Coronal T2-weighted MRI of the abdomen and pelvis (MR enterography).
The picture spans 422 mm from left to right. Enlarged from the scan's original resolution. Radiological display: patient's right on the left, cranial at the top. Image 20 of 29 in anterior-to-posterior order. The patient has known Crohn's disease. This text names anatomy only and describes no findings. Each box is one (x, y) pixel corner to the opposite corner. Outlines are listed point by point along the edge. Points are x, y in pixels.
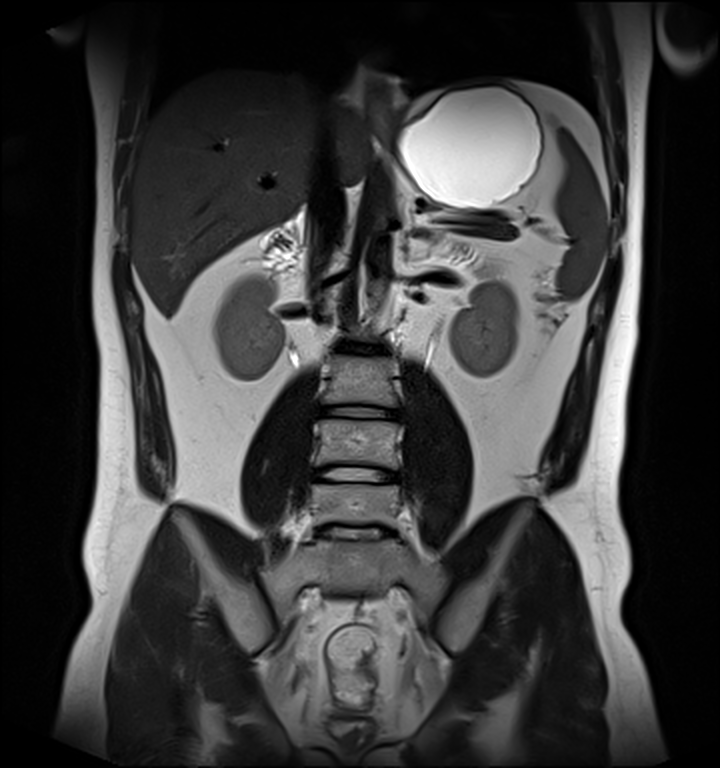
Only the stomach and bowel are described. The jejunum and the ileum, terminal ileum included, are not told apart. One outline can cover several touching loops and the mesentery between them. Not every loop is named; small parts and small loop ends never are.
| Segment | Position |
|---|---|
| stomach | box (392, 82) to (543, 213) |
| duodenum | box (258, 204) to (307, 277) |
| small intestine | box (440, 242) to (475, 267) |
| descending colon | box (532, 264) to (569, 337) |
| sigmoid colon | box (322, 622) to (379, 653) |
| rectum | box (322, 650) to (379, 755) |